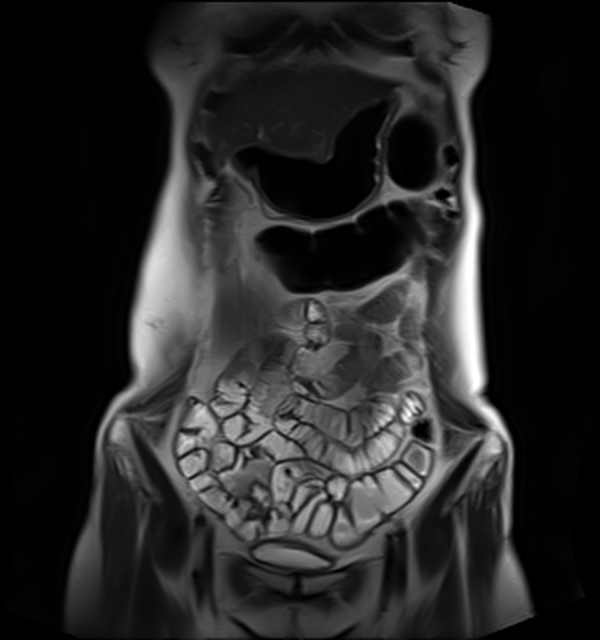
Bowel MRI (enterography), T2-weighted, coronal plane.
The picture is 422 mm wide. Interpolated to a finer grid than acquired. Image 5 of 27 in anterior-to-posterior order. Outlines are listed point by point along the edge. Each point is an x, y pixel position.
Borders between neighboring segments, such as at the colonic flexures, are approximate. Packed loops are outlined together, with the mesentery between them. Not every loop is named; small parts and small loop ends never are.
The slice passes through the stomach on both sides, the small bowel on both sides, the transverse colon and the sigmoid colon on the left side.
Stomach and bowel:
- Stomach: outline 392,94 401,98 401,107 383,136 383,185 375,199 347,217 321,223 288,217 272,209 254,184 232,165 232,156 238,148 256,142 265,142 284,152 323,156 330,134 344,118 364,104
- Small bowel: outline 396,282 405,286 399,313 387,323 368,323 367,327 381,340 378,360 394,354 409,358 409,373 397,384 395,391 387,395 397,404 404,392 413,390 423,398 425,411 405,426 397,451 385,463 349,482 345,499 337,506 327,535 317,539 307,535 286,535 251,543 242,541 219,515 198,499 176,469 172,440 186,400 195,396 207,402 214,395 216,378 240,350 276,334 287,336 299,348 293,360 296,376 310,380 325,378 350,344 332,335 323,347 306,349 304,326 286,325 280,319 282,306 294,300 315,298 325,306 331,318 332,310 355,310, excluding the area inside outline 364,366 367,367 363,372 363,385 371,390 367,399 351,409 342,409 328,403 328,400 341,396 356,383, outline 282,388 285,388 287,390 285,392 285,395 277,402 277,405 273,408 273,411 271,413 268,413 266,411 266,404 268,403 268,400 278,390 281,390, outline 216,436 219,436 219,439 218,439 215,443 212,443 211,445 208,447 206,444 207,444 208,442 211,442 212,440 216,437 and outline 240,472 249,472 251,479 241,493 234,493 226,487 226,482
- Transverse colon: outline 410,198 417,198 425,204 425,241 413,250 397,271 359,289 294,293 284,287 268,256 254,241 258,232 270,226 281,224 313,232 332,224 349,222 372,206; outline 408,114 421,114 435,126 439,136 439,173 423,191 406,191 398,187 390,179 386,167 388,134 392,126
- Sigmoid colon: outline 420,418 429,418 433,424 433,441 427,445 435,452 433,471 423,489 405,507 376,527 363,543 353,549 336,549 328,539 328,532 338,506 346,499 350,482 362,474 393,464 408,442 414,439 412,426